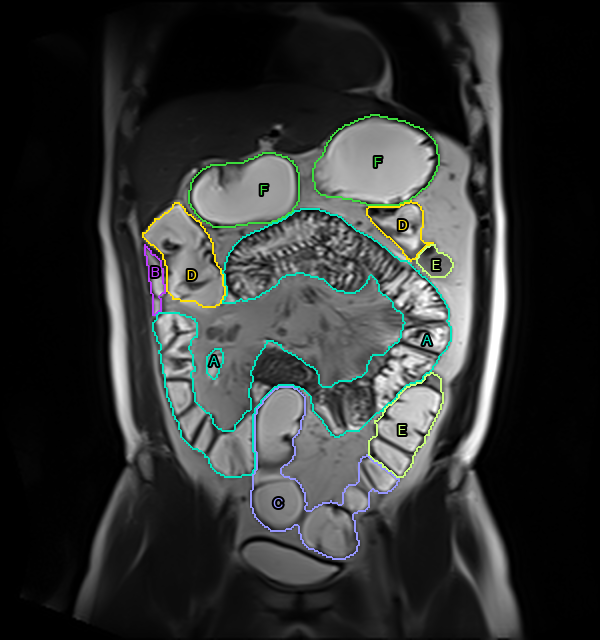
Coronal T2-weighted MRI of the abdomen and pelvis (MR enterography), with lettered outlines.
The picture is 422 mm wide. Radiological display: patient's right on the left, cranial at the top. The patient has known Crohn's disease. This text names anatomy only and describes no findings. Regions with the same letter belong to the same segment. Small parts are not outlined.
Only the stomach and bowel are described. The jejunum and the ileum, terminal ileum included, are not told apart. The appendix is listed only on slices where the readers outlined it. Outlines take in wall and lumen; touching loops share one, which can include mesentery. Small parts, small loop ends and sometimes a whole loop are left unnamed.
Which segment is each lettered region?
A: small intestine
B: ascending colon
C: sigmoid colon
D: transverse colon
E: descending colon
F: stomach